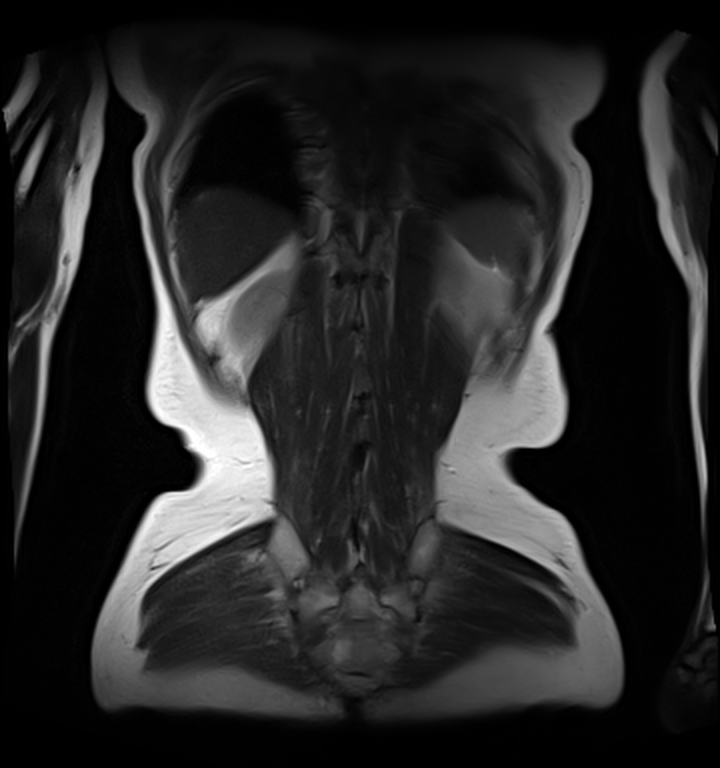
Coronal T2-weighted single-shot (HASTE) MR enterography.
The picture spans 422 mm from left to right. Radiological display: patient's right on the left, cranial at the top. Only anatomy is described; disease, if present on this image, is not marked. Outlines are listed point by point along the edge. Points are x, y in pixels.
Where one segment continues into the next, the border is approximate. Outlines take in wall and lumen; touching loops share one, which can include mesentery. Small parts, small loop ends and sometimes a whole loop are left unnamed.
None of the segments from stomach to rectum is seen here.